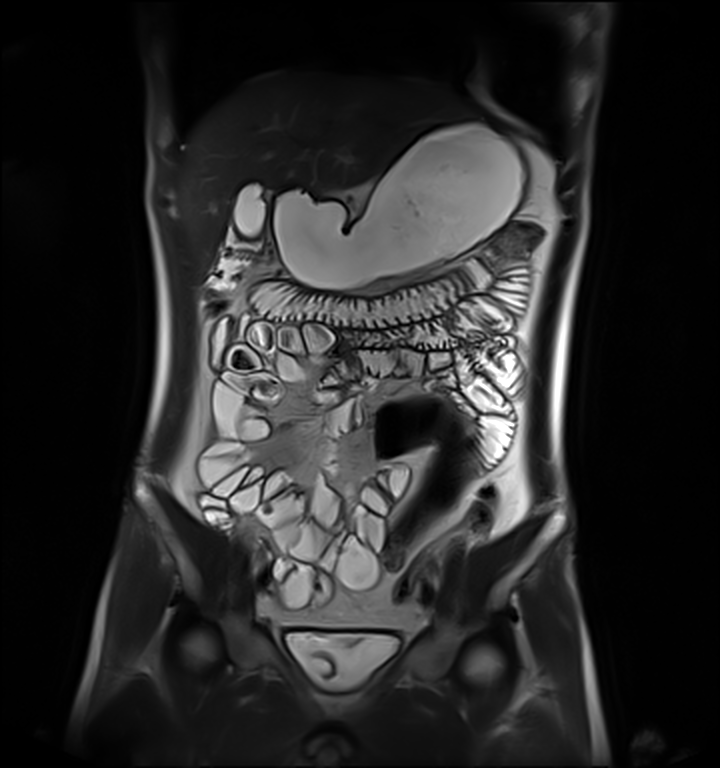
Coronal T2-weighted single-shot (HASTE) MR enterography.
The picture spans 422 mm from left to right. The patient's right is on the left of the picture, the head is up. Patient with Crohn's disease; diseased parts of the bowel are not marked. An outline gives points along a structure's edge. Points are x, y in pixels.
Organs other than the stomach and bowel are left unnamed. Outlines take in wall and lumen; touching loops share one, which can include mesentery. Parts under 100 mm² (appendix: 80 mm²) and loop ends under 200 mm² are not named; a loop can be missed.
Seen on this image: the stomach on both sides of the midline, the small bowel on both sides of the midline, the ascending colon to the right of the midline, the transverse colon to the left of the midline, the descending colon to the left of the midline and the sigmoid colon.
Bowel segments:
- Stomach: outline (466, 118) (495, 124) (521, 146) (529, 160) (531, 183) (527, 199) (497, 235) (441, 267) (399, 279) (382, 279) (355, 291) (318, 291) (290, 277) (276, 255) (270, 235) (270, 202) (276, 192) (303, 186) (318, 196) (339, 198) (355, 218) (378, 176) (418, 134) (432, 126)
- Small bowel: outline (488, 246) (523, 260) (531, 278) (527, 311) (515, 330) (523, 385) (513, 398) (517, 427) (505, 459) (489, 473) (472, 479) (472, 428) (460, 414) (445, 401) (428, 395) (419, 379) (382, 379) (361, 400) (363, 423) (338, 437) (333, 447) (341, 456) (335, 489) (345, 500) (346, 514) (356, 503) (360, 486) (378, 470) (396, 462) (411, 468) (411, 483) (387, 516) (387, 533) (379, 550) (383, 575) (367, 591) (348, 591) (336, 583) (331, 601) (321, 607) (299, 611) (282, 607) (270, 581) (270, 556) (274, 551) (270, 532) (253, 515) (244, 515) (231, 533) (224, 533) (210, 525) (196, 505) (196, 494) (202, 486) (194, 471) (194, 460) (210, 439) (210, 388) (216, 376) (208, 365) (208, 332) (214, 320) (242, 312) (259, 316) (260, 312) (246, 299) (246, 290) (256, 280) (291, 280) (318, 292) (375, 298) (413, 288) (461, 268) (479, 294) (498, 275) (482, 255), not counting the area inside outline (308, 358) (327, 362) (315, 382) (313, 401) (325, 410) (321, 437) (329, 444) (329, 463) (309, 489) (302, 489) (287, 469) (268, 469) (254, 461) (252, 448) (274, 433) (268, 412) (280, 403) (288, 384) (306, 379) (304, 360)
- Ascending colon: outline (228, 228) (237, 230) (240, 238) (261, 242) (263, 253) (231, 289) (223, 292) (231, 300) (229, 309) (217, 319) (208, 321) (200, 309) (200, 288) (208, 274) (219, 270) (222, 265) (222, 234)
- Transverse colon: outline (516, 218) (527, 218) (528, 220) (533, 220) (540, 226) (543, 226) (545, 235) (543, 236) (541, 243) (535, 248) (535, 251) (531, 257) (524, 257) (523, 259) (520, 259) (515, 255) (510, 255) (507, 251) (504, 251) (495, 245) (488, 245) (487, 247) (484, 247) (481, 255) (483, 256) (487, 267) (497, 275) (489, 282) (489, 285) (485, 289) (482, 289) (478, 293) (476, 284) (468, 277) (468, 274) (461, 267) (458, 267) (460, 262) (464, 258) (479, 252) (488, 242) (491, 242) (512, 220) (515, 220)
- Descending colon: outline (484, 484) (495, 484) (499, 490) (499, 505) (491, 533) (477, 539) (452, 539) (443, 551) (426, 549) (442, 532) (462, 523) (478, 488)
- Sigmoid colon: outline (412, 396) (437, 398) (461, 420) (473, 442) (473, 477) (457, 505) (438, 517) (415, 542) (408, 564) (422, 548) (439, 553) (411, 584) (409, 599) (394, 603) (392, 588) (402, 572) (390, 573) (380, 561) (380, 550) (396, 516) (416, 493) (434, 448) (420, 447) (385, 461) (376, 459) (374, 414) (386, 402)